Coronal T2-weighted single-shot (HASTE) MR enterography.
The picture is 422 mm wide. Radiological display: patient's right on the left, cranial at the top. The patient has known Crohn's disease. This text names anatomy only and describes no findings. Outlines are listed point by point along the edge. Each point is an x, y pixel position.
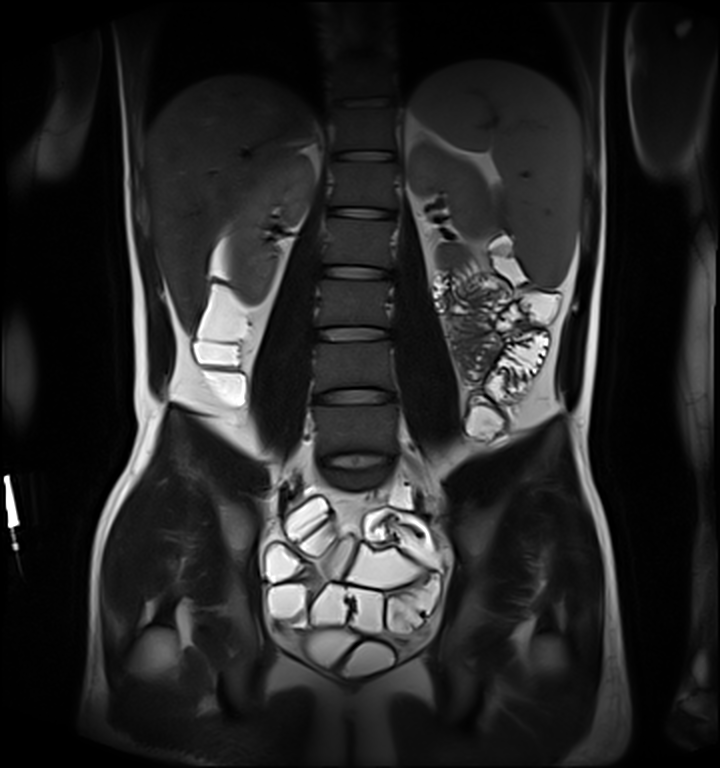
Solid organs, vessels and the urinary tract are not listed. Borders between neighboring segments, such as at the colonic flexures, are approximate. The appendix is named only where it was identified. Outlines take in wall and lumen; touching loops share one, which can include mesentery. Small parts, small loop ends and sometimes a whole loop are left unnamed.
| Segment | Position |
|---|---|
| small bowel | outline 270,542 289,544 295,555 309,560 313,568 313,577 301,578 305,584 305,629 282,625 268,613 264,599 264,590 268,587 264,548; outline 384,506 413,514 431,530 441,548 445,571 438,571 435,565 420,561 397,543 374,543 361,535 340,531 340,520 363,518 368,512; outline 468,264 499,278 514,296 530,288 538,292 555,288 563,296 549,330 551,349 533,391 515,411 506,409 484,391 481,381 464,381 448,345 444,322 432,303 434,276 |
| ascending colon | outline 220,240 225,240 227,246 231,287 251,312 251,329 241,344 241,367 249,382 241,409 228,409 220,403 190,353 190,336 208,297 208,262 |
| descending colon | outline 468,388 479,388 503,404 503,409 509,414 509,427 505,431 478,427 472,425 469,417 466,419 468,414 462,394; outline 502,232 513,238 515,255 533,286 517,295 492,273 488,259 488,242 |
| sigmoid colon | outline 312,496 323,496 331,502 333,527 338,536 355,534 369,540 374,548 397,544 420,564 437,568 445,585 419,633 403,641 394,639 386,623 382,592 387,589 366,589 345,581 328,583 322,579 317,561 296,555 282,535 282,524 288,508; outline 400,472 409,472 413,476 413,509 386,505 390,484; outline 464,418 469,420 472,426 483,428 492,434 507,432 505,441 499,445 488,445 468,437 464,433 |
| rectum | outline 340,622 355,626 376,640 387,640 397,650 395,665 363,679 344,679 335,671 312,663 302,647 304,636 316,624 335,628 |